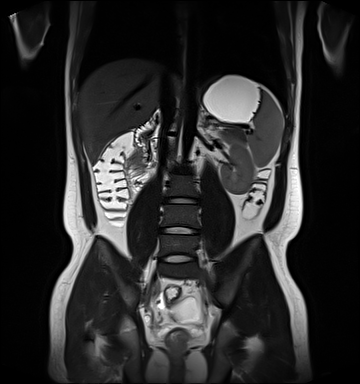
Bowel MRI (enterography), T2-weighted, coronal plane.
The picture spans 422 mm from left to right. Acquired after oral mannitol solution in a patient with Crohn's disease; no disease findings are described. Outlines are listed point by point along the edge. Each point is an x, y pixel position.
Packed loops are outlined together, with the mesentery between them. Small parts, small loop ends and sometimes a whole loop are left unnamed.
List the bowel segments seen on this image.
The slice passes through the stomach on the patient's left, the duodenum on the patient's right, the jejunum/ileum, the ascending colon on the patient's right, the descending colon on the patient's left, the sigmoid colon and the rectum.
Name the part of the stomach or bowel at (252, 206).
Descending colon.
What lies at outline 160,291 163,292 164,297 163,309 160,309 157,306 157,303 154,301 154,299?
Jejunum/ileum.
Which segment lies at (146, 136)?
Duodenum.
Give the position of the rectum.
Outline 173,328 185,328 188,334 188,345 179,353 176,353 164,343 165,335.
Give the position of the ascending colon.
Outline 128,131 133,131 133,150 125,159 123,164 130,198 122,226 115,226 105,216 99,203 91,167 111,141.